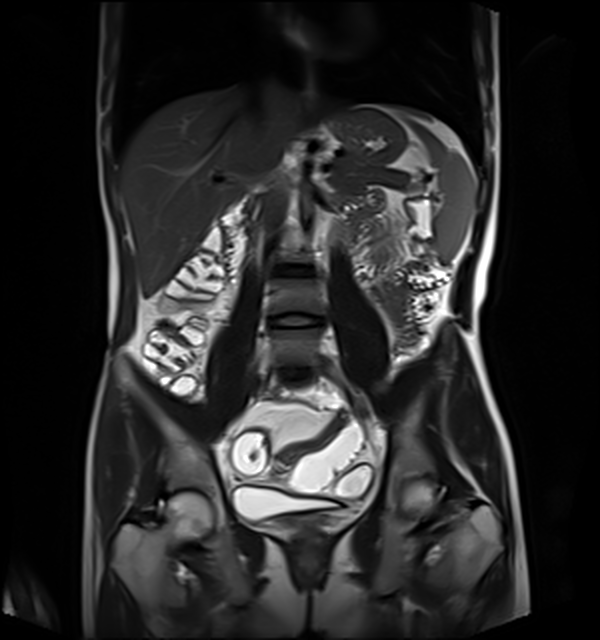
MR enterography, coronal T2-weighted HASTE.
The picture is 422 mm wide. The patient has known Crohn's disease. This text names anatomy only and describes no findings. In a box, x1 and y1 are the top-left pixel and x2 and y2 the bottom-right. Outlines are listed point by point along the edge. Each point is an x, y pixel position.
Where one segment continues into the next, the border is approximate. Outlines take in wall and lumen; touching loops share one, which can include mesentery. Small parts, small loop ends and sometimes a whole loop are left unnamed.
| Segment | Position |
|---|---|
| stomach | box x1=330 y1=108 x2=407 y2=163 |
| duodenum | box x1=218 y1=194 x2=253 y2=283 |
| small bowel | outline 192,316 201,316 207,322 207,331 201,345 197,347 190,345 178,333 180,324; outline 322,382 341,394 349,413 365,430 365,445 355,463 340,471 333,481 317,493 292,491 286,485 292,468 279,459 270,459 267,467 257,475 240,473 230,461 230,450 244,430 263,430 271,440 273,458 292,442 311,440 334,417 333,411 316,411 299,401 266,399 264,392 268,388 279,386 296,398 303,398; outline 368,184 377,184 385,192 391,222 389,229 373,242 373,251 383,256 407,236 411,238 416,256 421,258 433,250 449,268 451,279 441,288 441,297 425,329 416,325 413,329 396,333 386,312 372,295 370,284 354,275 348,236 340,219 340,206 348,194 |
| cecum | outline 146,342 159,348 159,365 162,368 183,368 186,374 191,374 197,380 197,389 191,397 172,393 146,371 140,351 142,344 |
| ascending colon | outline 214,226 223,232 223,253 219,258 223,268 223,289 209,311 192,311 177,328 179,337 189,346 195,359 181,367 166,369 160,365 160,348 146,341 156,320 162,317 158,307 162,288 200,247 |
| descending colon | outline 416,326 425,332 424,336 429,336 429,343 421,348 421,353 412,355 403,363 396,363 394,346 398,343 400,334 413,334; box x1=402 y1=176 x2=437 y2=257 |
| sigmoid colon | box x1=332 y1=462 x2=375 y2=501 |